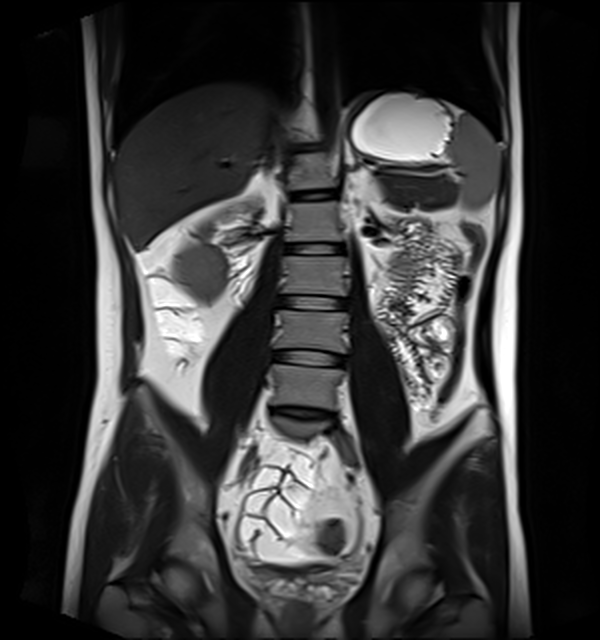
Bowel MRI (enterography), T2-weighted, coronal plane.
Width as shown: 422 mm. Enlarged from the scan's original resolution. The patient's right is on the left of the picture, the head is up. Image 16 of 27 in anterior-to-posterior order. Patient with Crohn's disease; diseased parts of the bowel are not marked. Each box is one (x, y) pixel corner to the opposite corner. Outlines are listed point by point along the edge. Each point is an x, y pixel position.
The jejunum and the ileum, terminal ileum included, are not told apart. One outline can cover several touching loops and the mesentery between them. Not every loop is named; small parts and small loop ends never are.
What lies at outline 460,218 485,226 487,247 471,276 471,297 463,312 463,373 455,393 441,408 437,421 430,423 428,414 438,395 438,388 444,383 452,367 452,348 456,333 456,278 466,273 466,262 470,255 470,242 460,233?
Descending colon.
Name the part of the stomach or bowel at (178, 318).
Ascending colon.
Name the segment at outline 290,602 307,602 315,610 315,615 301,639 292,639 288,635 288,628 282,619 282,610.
Rectum.
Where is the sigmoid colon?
Box (314, 516) to (345, 555).
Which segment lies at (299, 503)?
Small intestine (jejunum and ileum).
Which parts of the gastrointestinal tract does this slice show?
Seen on this image: the stomach to the left of the midline, the duodenum to the right of the midline, the small intestine (jejunum and ileum) on both sides of the midline, the appendix to the right of the midline, the ascending colon to the right of the midline, the transverse colon to the right of the midline, the descending colon to the left of the midline, the sigmoid colon and the rectum.